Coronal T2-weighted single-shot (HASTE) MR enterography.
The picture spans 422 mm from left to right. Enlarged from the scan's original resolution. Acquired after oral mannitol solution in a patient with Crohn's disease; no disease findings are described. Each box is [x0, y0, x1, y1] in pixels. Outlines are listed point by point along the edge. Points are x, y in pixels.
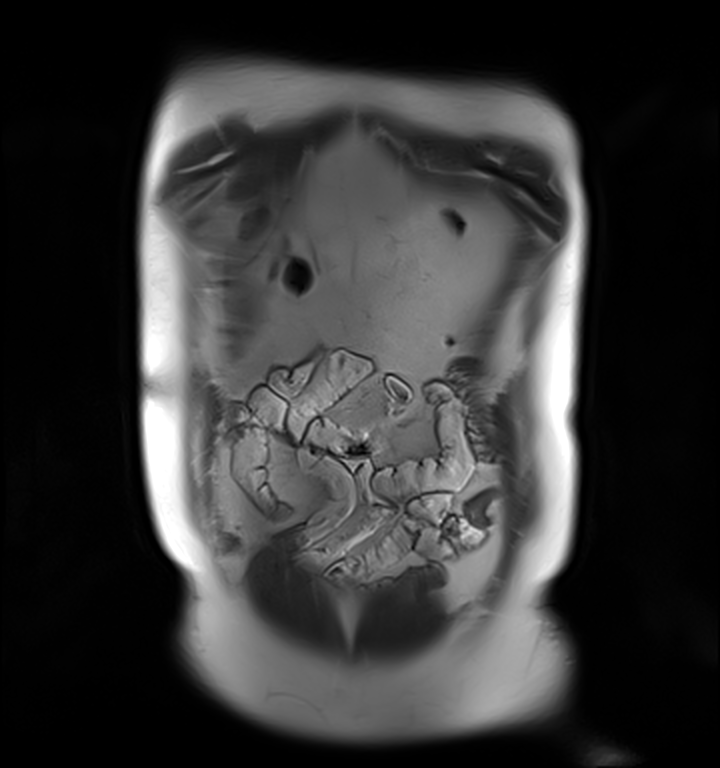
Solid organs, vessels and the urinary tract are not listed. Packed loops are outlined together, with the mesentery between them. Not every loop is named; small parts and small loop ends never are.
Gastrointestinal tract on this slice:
- Small intestine: box [222, 348, 497, 585]; box [382, 372, 413, 417]
- Transverse colon: box [282, 256, 313, 295]; box [440, 208, 465, 235]